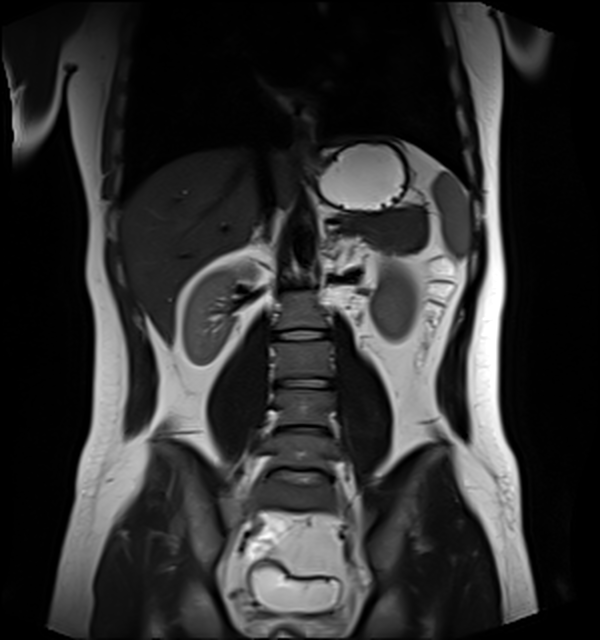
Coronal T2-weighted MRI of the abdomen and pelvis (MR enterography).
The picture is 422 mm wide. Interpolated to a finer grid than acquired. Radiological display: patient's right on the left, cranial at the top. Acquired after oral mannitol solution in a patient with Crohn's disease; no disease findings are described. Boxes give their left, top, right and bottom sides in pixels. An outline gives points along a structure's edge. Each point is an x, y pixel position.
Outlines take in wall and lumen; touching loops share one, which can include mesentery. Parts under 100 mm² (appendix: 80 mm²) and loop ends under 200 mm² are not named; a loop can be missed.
The slice passes through the stomach, the descending colon on the patient's left and the sigmoid colon on both sides of the midline.
Stomach: box left=312, top=140, right=409, bottom=213.
The descending colon lies at outline (432, 252) (439, 252) (453, 262) (455, 291) (429, 340) (423, 363) (418, 367) (416, 358) (426, 337) (424, 300) (430, 279) (426, 260).
Sigmoid colon: box left=246, top=558, right=343, bottom=617.